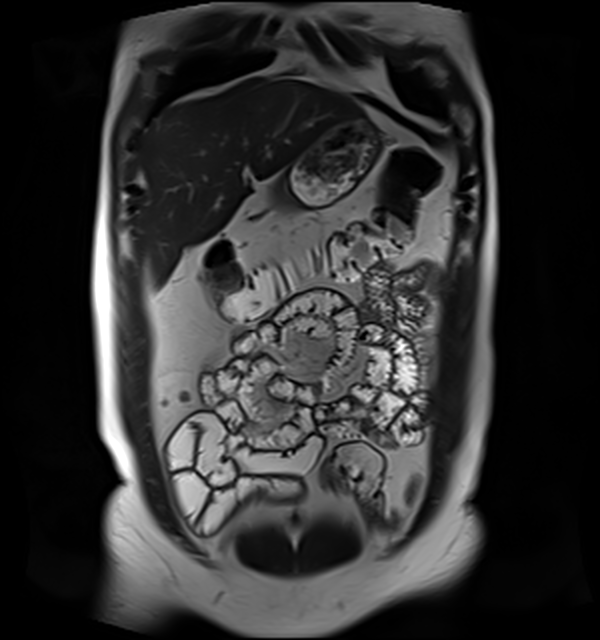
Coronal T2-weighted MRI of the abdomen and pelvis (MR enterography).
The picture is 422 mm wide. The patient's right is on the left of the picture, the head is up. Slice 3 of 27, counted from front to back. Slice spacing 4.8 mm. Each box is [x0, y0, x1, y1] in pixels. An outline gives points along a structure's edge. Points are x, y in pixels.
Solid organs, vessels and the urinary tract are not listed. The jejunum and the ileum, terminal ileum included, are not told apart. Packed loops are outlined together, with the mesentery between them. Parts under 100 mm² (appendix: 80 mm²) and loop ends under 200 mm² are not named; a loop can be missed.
The slice passes through the stomach, the small intestine on both sides of the midline, the transverse colon on both sides of the midline and the sigmoid colon.
{"stomach": "box [270, 118, 383, 209]", "small intestine": "outline 418,260 431,260 443,270 441,289 429,296 429,363 421,376 423,387 429,394 425,439 419,445 402,445 395,449 386,449 365,439 330,439 315,467 303,478 307,486 303,499 295,503 252,499 242,505 215,535 194,535 176,507 164,459 164,442 182,418 204,407 198,395 198,374 202,370 221,368 232,357 232,336 255,328 292,294 323,286 333,288 354,304 359,304 364,299 360,278 368,270 382,262 387,262 394,270 403,270, not counting the area inside outline 292,334 303,334 310,340 333,342 333,349 325,367 315,381 298,381 288,377 284,373 284,364 272,353 281,352, outline 360,346 365,348 367,354 363,366 363,379 352,383 343,395 332,399 338,378 350,371 356,350 and outline 258,388 263,388 269,397 276,402 289,402 291,409 289,411 270,411 256,397", "transverse colon": "box [198, 236, 299, 323]; outline 398,146 421,146 443,164 441,183 419,202 413,241 403,253 374,265 353,283 336,283 323,273 314,273 310,263 312,248 323,244 332,232 343,230 352,220 370,219 376,203 376,178 390,150", "sigmoid colon": "outline 350,440 365,440 387,458 381,489 388,508 401,508 406,484 412,476 419,478 415,503 401,527 393,533 376,531 366,525 360,513 360,500 353,489 347,495 328,495 316,485 316,468 332,453 334,446"}